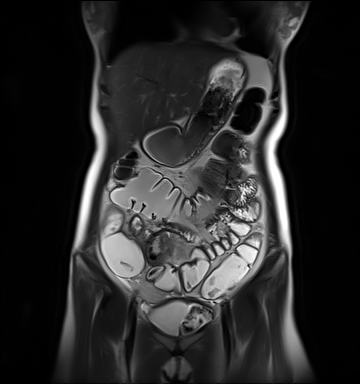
Magnetic resonance enterography at 3 T, coronal T2 HASTE: 5 images, anterior to posterior.
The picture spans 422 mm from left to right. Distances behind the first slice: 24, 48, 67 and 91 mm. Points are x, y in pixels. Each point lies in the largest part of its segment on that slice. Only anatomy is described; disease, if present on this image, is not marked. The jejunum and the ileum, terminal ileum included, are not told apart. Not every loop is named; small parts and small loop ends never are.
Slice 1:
Stomach (170, 145), small intestine (jejunum and ileum) (246, 229), cecum (117, 251), ascending colon (114, 219), transverse colon (143, 190), sigmoid colon (235, 267).
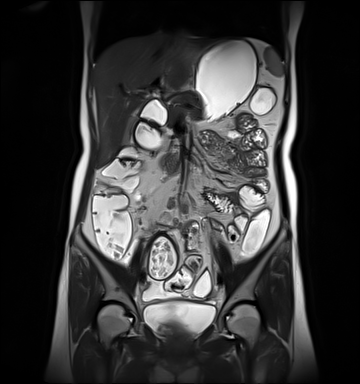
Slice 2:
Stomach (226, 75), duodenum (155, 110), small intestine (jejunum and ileum) (257, 197), cecum (122, 253), ascending colon (110, 216), transverse colon (123, 171), descending colon (263, 219), sigmoid colon (253, 239).
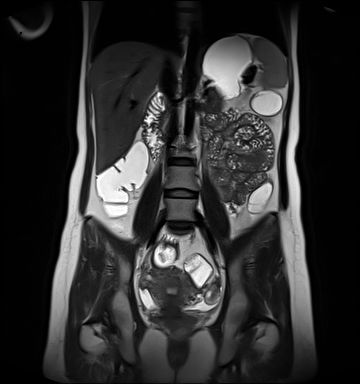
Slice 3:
Stomach (224, 64), duodenum (152, 136), small intestine (jejunum and ileum) (237, 207), ascending colon (113, 185), descending colon (266, 103), sigmoid colon (199, 270).
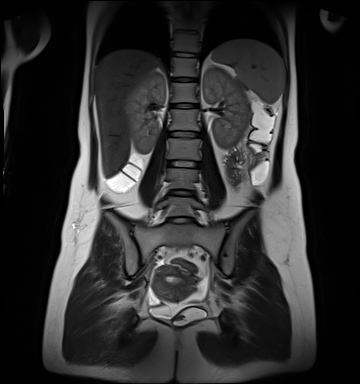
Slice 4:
Small intestine (jejunum and ileum) (245, 153), ascending colon (127, 176), descending colon (263, 119), sigmoid colon (189, 265), rectum (190, 314).
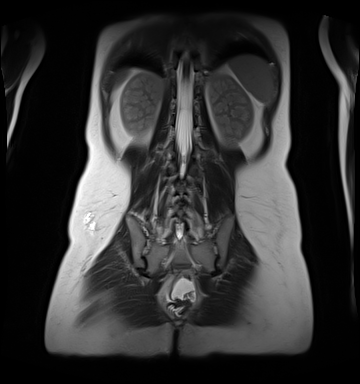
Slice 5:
Rectum (182, 293).
Summary: stomach on slices 1, 2 and 3; duodenum on slices 2 and 3; small intestine (jejunum and ileum) on slices 1, 2, 3 and 4; cecum on slices 1 and 2; ascending colon on slices 1, 2, 3 and 4; transverse colon on slices 1 and 2; descending colon on slices 2, 3 and 4; sigmoid colon on slices 1, 2, 3 and 4; rectum on slices 4 and 5.